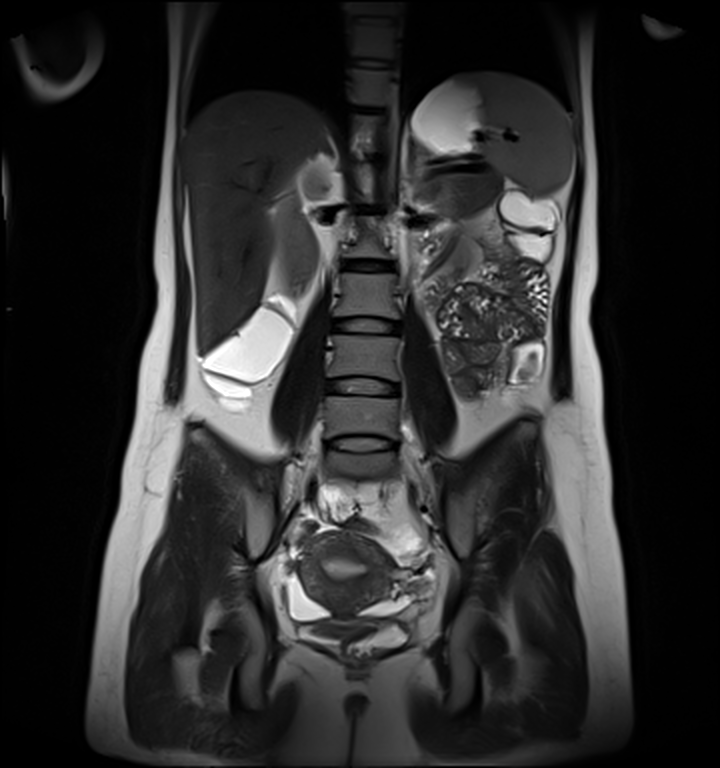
MR enterography, coronal T2-weighted HASTE.
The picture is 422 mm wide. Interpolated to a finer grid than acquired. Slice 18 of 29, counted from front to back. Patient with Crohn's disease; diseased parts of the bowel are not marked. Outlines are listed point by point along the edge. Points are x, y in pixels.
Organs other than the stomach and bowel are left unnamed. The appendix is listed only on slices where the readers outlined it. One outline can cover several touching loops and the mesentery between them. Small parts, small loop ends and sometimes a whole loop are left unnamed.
Stomach: outline 448,78 463,78 479,88 483,96 483,129 473,136 475,149 471,153 434,157 412,139 408,120 416,102.
The small bowel occupies outline 424,234 437,238 441,244 433,263 425,264 426,276 431,272 441,280 452,268 463,268 465,275 471,276 496,248 505,248 520,260 543,266 549,276 549,309 543,335 512,343 507,348 499,383 473,401 456,393 438,345 440,332 434,323 432,306 410,275.
Ascending colon: outline 270,292 281,292 295,302 293,341 275,371 253,386 247,409 228,413 208,391 196,358 229,334.
The descending colon appears in 2 parts: outline 508,188 519,188 532,198 551,198 559,206 555,247 543,265 520,259 504,241 496,204; outline 536,336 543,336 545,340 545,371 541,379 517,399 504,401 500,392 504,385 508,348 520,340.
Sigmoid colon, 2 separate parts: outline 322,484 337,486 350,498 355,496 361,502 361,515 373,520 383,535 376,539 365,529 330,525 314,509 314,496; outline 398,524 405,524 417,532 425,546 425,553 405,567 400,567 392,559 384,545 388,539 386,534.
The rectum occupies outline 386,618 401,620 409,628 411,637 403,649 363,659 352,659 342,653 340,644 344,640 377,626.